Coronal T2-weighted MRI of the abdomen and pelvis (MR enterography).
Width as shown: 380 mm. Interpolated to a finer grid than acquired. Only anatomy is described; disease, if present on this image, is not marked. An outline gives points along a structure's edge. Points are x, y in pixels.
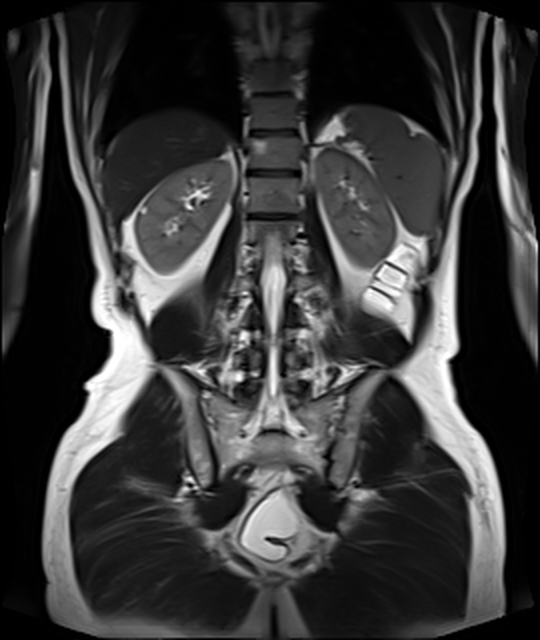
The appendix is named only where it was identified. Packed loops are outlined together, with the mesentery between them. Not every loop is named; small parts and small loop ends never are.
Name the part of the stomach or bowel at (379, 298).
Descending colon.
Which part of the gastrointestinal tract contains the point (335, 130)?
Stomach.
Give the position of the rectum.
Outline (274, 486) (289, 486) (297, 494) (303, 510) (303, 523) (299, 533) (287, 542) (289, 555) (277, 563) (268, 563) (244, 551) (236, 541) (236, 534) (246, 512).
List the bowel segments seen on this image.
Seen on this image: the stomach to the left of the midline, the descending colon to the left of the midline and the rectum.